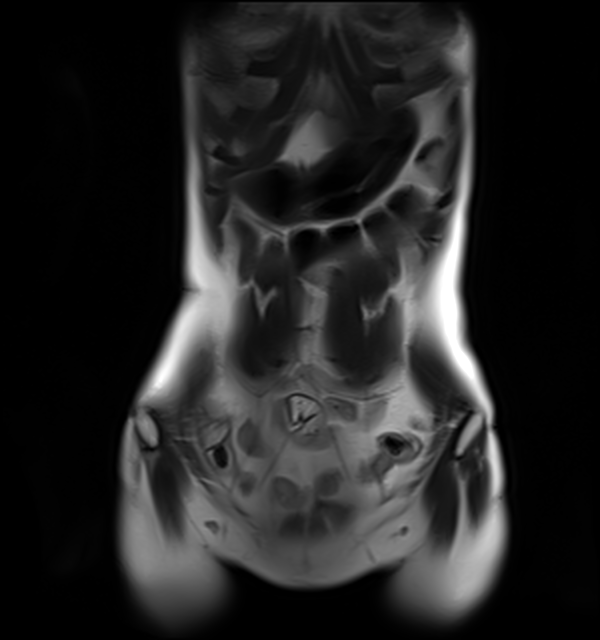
Coronal T2-weighted MRI of the abdomen and pelvis (MR enterography).
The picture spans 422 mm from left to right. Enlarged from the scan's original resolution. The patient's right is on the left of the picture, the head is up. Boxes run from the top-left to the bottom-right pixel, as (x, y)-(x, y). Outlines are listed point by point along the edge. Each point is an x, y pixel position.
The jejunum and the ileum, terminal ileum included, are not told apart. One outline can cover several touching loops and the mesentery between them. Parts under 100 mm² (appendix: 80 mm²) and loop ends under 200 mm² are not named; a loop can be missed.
The slice passes through the stomach on both sides, the small bowel, the cecum on the right side, the transverse colon on both sides and the sigmoid colon on the left side.
{"stomach": "outline (402, 106) (411, 106) (419, 118) (417, 141) (395, 179) (357, 213) (325, 221) (308, 219) (278, 225) (258, 215) (240, 197) (240, 180) (276, 164) (287, 164) (302, 174) (311, 174) (344, 144) (383, 132) (392, 114)", "small bowel": "box (236, 420)-(265, 457); box (270, 478)-(305, 507); box (272, 366)-(357, 449); box (316, 470)-(341, 495)", "cecum": "box (198, 422)-(235, 477)", "transverse colon": "outline (402, 186) (417, 188) (423, 205) (415, 223) (393, 245) (378, 247) (362, 229) (359, 245) (353, 251) (320, 259) (299, 273) (278, 277) (267, 289) (260, 287) (257, 281) (244, 281) (242, 240) (232, 227) (234, 218) (245, 218) (255, 230) (259, 258) (266, 242) (272, 238) (285, 244) (292, 232) (302, 228) (325, 230) (342, 222) (359, 224) (368, 212) (381, 208) (386, 198)", "sigmoid colon": "outline (386, 432) (417, 436) (421, 440) (421, 451) (409, 463) (398, 463) (390, 467) (381, 481) (362, 481) (358, 477) (358, 470) (376, 453) (376, 438)"}